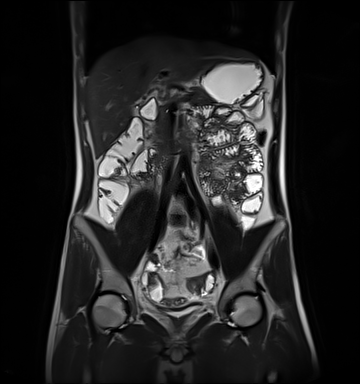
Coronal T2-weighted single-shot (HASTE) MR enterography.
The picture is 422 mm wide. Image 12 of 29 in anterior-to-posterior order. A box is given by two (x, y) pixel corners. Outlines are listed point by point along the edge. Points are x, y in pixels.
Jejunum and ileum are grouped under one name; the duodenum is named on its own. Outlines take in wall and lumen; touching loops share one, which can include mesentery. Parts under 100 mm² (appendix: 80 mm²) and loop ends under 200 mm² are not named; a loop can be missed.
The stomach occupies box (199, 60)-(264, 105).
The duodenum lies in 2 separate regions: box (138, 97)-(159, 121); outline (205, 104) (210, 104) (214, 107) (207, 117) (202, 119) (201, 130) (192, 147) (188, 151) (177, 152) (170, 155) (166, 162) (157, 172) (149, 172) (149, 164) (155, 153) (158, 151) (160, 144) (164, 142) (173, 142) (175, 139) (180, 136) (182, 130) (185, 128) (186, 111) (193, 105).
Jejunum/ileum, 5 separate parts: outline (149, 147) (153, 147) (156, 152) (150, 159) (147, 170) (151, 174) (156, 173) (144, 183) (139, 183) (129, 176) (129, 166) (141, 151); outline (152, 254) (156, 254) (162, 265) (174, 269) (173, 272) (166, 272) (160, 268) (156, 271) (164, 285) (164, 297) (174, 299) (183, 297) (186, 299) (186, 301) (181, 305) (166, 306) (161, 303) (156, 303) (145, 296) (140, 281) (140, 276) (146, 261); box (186, 270)-(216, 297); box (192, 246)-(206, 261); outline (215, 105) (229, 106) (232, 109) (240, 110) (243, 113) (245, 118) (253, 124) (257, 131) (256, 142) (263, 158) (263, 168) (261, 171) (263, 185) (261, 190) (245, 198) (236, 207) (227, 202) (223, 202) (222, 198) (218, 195) (214, 195) (210, 199) (202, 190) (199, 182) (198, 166) (200, 156) (197, 149) (199, 134) (203, 128) (204, 120) (214, 110), minus the area inside outline (220, 159) (226, 162) (233, 160) (234, 161) (221, 173) (222, 176) (217, 177) (214, 174) (214, 163).
The ascending colon lies at outline (134, 116) (141, 117) (145, 126) (142, 148) (136, 156) (128, 161) (122, 169) (112, 177) (113, 179) (118, 177) (130, 179) (129, 194) (116, 212) (99, 212) (97, 208) (97, 181) (98, 179) (108, 178) (98, 177) (96, 169) (101, 163) (105, 151) (127, 129).
The transverse colon lies in 2 separate regions: outline (135, 157) (127, 165) (128, 166) (128, 173) (129, 174) (128, 175) (127, 175) (126, 176) (118, 176) (115, 178) (113, 178) (113, 177) (115, 175) (116, 175) (119, 172) (120, 172) (123, 169) (124, 166) (128, 162) (129, 162); outline (258, 92) (262, 92) (255, 100) (254, 104) (252, 106) (248, 106) (247, 107) (241, 107) (240, 106) (242, 102) (243, 102) (247, 98) (251, 96) (253, 94).
The descending colon lies in 3 separate regions: outline (262, 93) (263, 93) (265, 104) (265, 114) (262, 119) (254, 120) (253, 118) (245, 115) (241, 108) (252, 107); outline (259, 191) (262, 191) (263, 198) (261, 207) (256, 216) (241, 217) (242, 202); box (257, 131)-(266, 145).